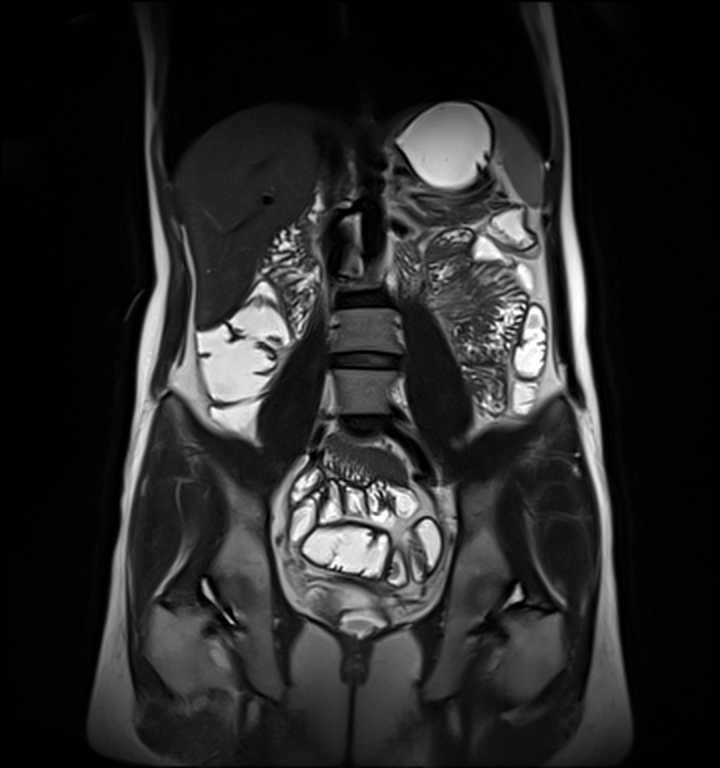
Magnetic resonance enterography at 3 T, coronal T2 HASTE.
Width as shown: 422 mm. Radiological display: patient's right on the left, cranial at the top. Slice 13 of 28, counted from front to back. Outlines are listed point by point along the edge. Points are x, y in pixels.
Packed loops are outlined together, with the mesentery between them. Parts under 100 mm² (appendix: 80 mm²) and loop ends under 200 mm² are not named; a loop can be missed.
The slice passes through the stomach on the patient's left, the duodenum on the patient's right, the small intestine on both sides of the midline, the ascending colon on the patient's right, the transverse colon on the patient's left, the descending colon on the patient's left, the sigmoid colon on both sides of the midline and the rectum.
Stomach: outline 440,100 475,102 487,112 495,128 491,159 479,181 463,193 442,193 424,185 392,143 394,134 412,116.
The duodenum is seen at outline 314,192 321,194 325,204 317,225 309,230 311,251 321,264 321,285 303,337 290,341 280,296 258,270 272,236 310,205.
Small intestine, 2 separate parts: outline 328,434 358,448 395,450 409,470 419,509 407,519 396,517 381,525 363,515 346,515 335,523 318,523 301,539 292,541 288,537 288,488 302,468 322,463 322,456 330,451 326,445; outline 454,226 469,226 477,232 471,248 476,260 509,264 531,286 531,303 525,310 517,343 507,358 507,411 495,419 482,417 476,411 450,343 448,326 428,305 422,276 408,285 402,275 402,268 405,274 416,267 416,254 433,254 438,249 438,230.
The ascending colon lies at outline 254,288 262,298 277,300 291,343 277,354 275,375 255,419 242,427 225,407 210,403 200,385 194,330 227,318.
Transverse colon: outline 494,214 499,237 517,250 519,259 529,266 533,285 528,285 509,263 474,257 472,248 476,238.
The descending colon lies in 2 separate regions: outline 510,204 523,204 527,208 527,225 541,242 535,259 522,259 520,252 500,237 496,214; outline 530,304 539,304 545,314 547,355 545,367 537,380 537,401 533,402 525,417 518,417 512,413 510,401 516,381 512,350 518,343.
The sigmoid colon lies at outline 422,516 431,516 441,526 443,555 435,571 419,583 410,581 403,587 392,587 383,579 372,581 332,573 314,567 298,551 298,542 314,526 344,520 383,528 391,534 394,544 405,548 410,526.
The rectum occupies outline 328,580 367,582 375,588 377,601 385,606 389,623 371,639 361,641 351,631 344,631 340,627 342,610 328,591.